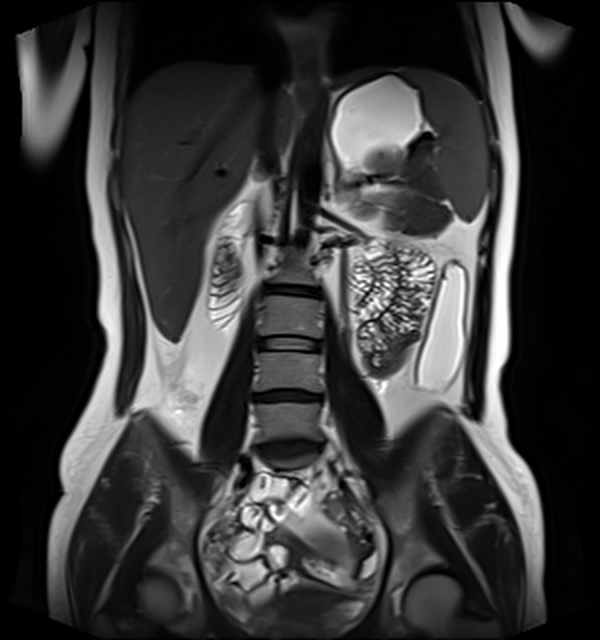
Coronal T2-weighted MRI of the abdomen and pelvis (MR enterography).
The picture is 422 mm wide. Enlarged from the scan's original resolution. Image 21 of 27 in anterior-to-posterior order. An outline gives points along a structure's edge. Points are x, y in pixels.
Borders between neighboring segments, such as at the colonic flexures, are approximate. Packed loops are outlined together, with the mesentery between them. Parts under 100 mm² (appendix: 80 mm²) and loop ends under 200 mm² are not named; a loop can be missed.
This slice shows the stomach to the left of the midline, the duodenum to the right of the midline, the jejunum/ileum on both sides of the midline, the descending colon to the left of the midline and the sigmoid colon.
Stomach: outline 386,72 399,74 421,90 425,129 405,151 374,155 369,162 373,168 371,175 344,171 328,143 332,106 344,90.
The duodenum is seen at outline 242,200 249,204 249,233 237,254 243,303 233,323 227,329 218,329 208,319 206,311 214,230 224,212.
Jejunum/ileum, 2 separate parts: outline 260,472 299,478 313,494 313,503 303,517 290,513 273,531 263,534 268,546 285,544 293,552 293,567 309,577 304,577 295,587 276,595 271,601 256,605 253,611 236,611 222,603 216,595 216,580 204,571 204,544 208,530 218,520 236,515 242,498, not counting the area inside outline 228,558 233,562 233,565 231,566 231,569 229,571 222,573 222,570 224,569 224,564 226,563 226,560; outline 372,238 385,240 392,246 421,248 435,262 433,301 421,322 419,339 407,350 403,367 387,380 383,391 366,375 362,356 356,347 356,332 348,323 346,305 346,278 352,254.
Descending colon: outline 448,260 457,260 467,270 469,278 465,353 453,385 443,393 428,393 414,387 414,362 424,339 442,268.
The sigmoid colon occupies outline 278,524 285,526 306,546 337,560 333,567 343,568 351,578 351,585 336,587 322,583 296,569 292,563 294,552 285,543 268,545 264,539 264,534 273,532.